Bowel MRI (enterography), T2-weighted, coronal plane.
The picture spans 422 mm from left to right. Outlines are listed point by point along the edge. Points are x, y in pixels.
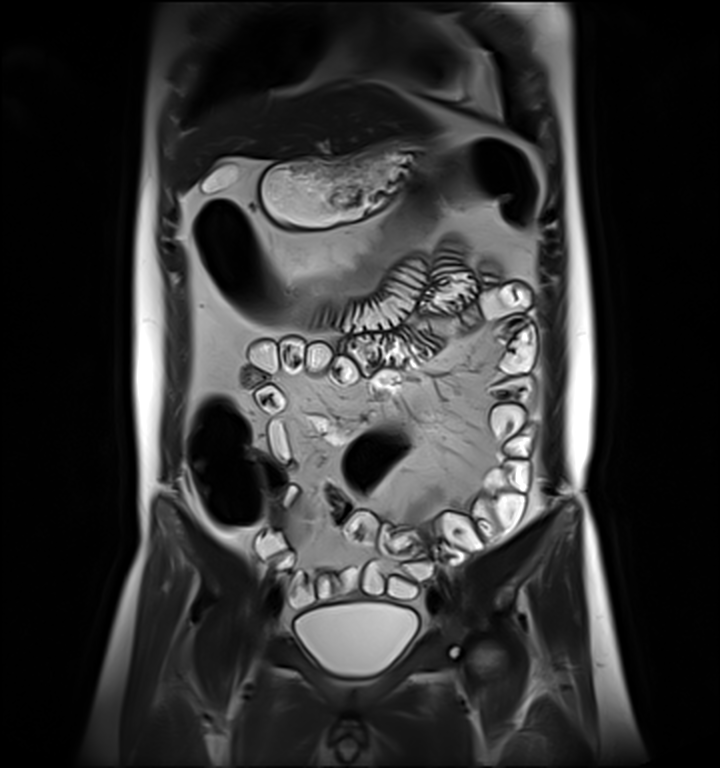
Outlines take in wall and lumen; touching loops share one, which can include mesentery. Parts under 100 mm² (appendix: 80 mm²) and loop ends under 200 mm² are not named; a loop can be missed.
The slice passes through the stomach on both sides of the midline, the small intestine on both sides of the midline, the cecum to the right of the midline, the ascending colon to the right of the midline, the transverse colon on both sides of the midline, the descending colon to the left of the midline and the sigmoid colon.
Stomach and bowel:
- Stomach: outline (410, 140) (421, 142) (427, 157) (401, 184) (393, 205) (375, 217) (327, 231) (284, 231) (272, 225) (260, 211) (256, 199) (258, 176) (278, 160) (302, 154) (339, 156) (376, 144)
- Small intestine: outline (448, 234) (459, 236) (467, 244) (467, 263) (472, 268) (482, 260) (491, 260) (499, 266) (504, 280) (525, 280) (535, 292) (539, 355) (533, 370) (537, 389) (531, 417) (537, 422) (537, 437) (525, 515) (513, 531) (490, 541) (459, 567) (438, 565) (433, 575) (421, 582) (419, 593) (411, 601) (354, 591) (294, 609) (288, 603) (290, 576) (260, 561) (252, 551) (252, 538) (270, 523) (268, 512) (272, 508) (262, 474) (246, 452) (250, 448) (268, 449) (264, 430) (270, 416) (240, 385) (238, 374) (246, 363) (246, 348) (256, 338) (277, 340) (288, 334) (325, 340) (335, 346) (339, 331) (314, 327) (322, 304) (345, 304) (352, 298) (369, 296) (392, 264) (408, 254) (429, 256), minus the area inside outline (484, 324) (491, 324) (493, 339) (503, 348) (495, 364) (497, 375) (487, 386) (495, 400) (487, 410) (487, 427) (501, 443) (497, 465) (485, 472) (481, 489) (469, 502) (467, 511) (442, 509) (419, 525) (402, 525) (367, 507) (356, 507) (343, 489) (328, 481) (323, 495) (333, 525) (346, 540) (373, 548) (382, 556) (397, 558) (399, 573) (386, 575) (377, 559) (341, 569) (318, 567) (313, 573) (296, 567) (298, 552) (284, 533) (282, 522) (284, 512) (300, 499) (302, 488) (288, 479) (288, 470) (298, 467) (286, 424) (280, 419) (288, 407) (288, 398) (272, 378) (278, 372) (312, 378) (327, 376) (342, 386) (365, 380) (372, 394) (393, 396) (408, 372) (435, 358) (452, 338) (467, 336); outline (368, 410) (373, 412) (373, 421) (365, 424) (365, 431) (337, 445) (316, 435) (306, 419) (308, 414) (323, 414) (340, 430) (357, 430) (366, 419)
- Cecum: outline (228, 454) (241, 454) (253, 466) (261, 484) (263, 513) (257, 523) (241, 529) (214, 527) (196, 503) (194, 474)
- Ascending colon: outline (210, 394) (223, 394) (233, 400) (237, 411) (251, 424) (253, 441) (243, 453) (228, 453) (194, 473) (188, 461) (190, 422) (200, 400)
- Transverse colon: outline (418, 174) (427, 174) (439, 188) (437, 205) (441, 211) (435, 227) (421, 241) (414, 239) (381, 268) (379, 285) (373, 291) (354, 293) (345, 303) (339, 299) (312, 303) (317, 308) (313, 327) (294, 327) (289, 321) (268, 327) (240, 317) (220, 297) (198, 261) (192, 220) (208, 198) (229, 198) (251, 218) (271, 269) (282, 284) (292, 278) (337, 274) (378, 243) (384, 222) (404, 203) (400, 194); outline (482, 136) (499, 136) (525, 150) (537, 181) (506, 187) (495, 199) (472, 199) (465, 207) (450, 207) (440, 185) (440, 164) (452, 148)
- Descending colon: outline (534, 182) (539, 182) (539, 187) (531, 225) (525, 231) (518, 231) (509, 221) (498, 219) (500, 194) (506, 188)
- Sigmoid colon: outline (368, 430) (401, 430) (407, 434) (411, 447) (367, 497) (360, 497) (344, 481) (342, 456) (348, 444)